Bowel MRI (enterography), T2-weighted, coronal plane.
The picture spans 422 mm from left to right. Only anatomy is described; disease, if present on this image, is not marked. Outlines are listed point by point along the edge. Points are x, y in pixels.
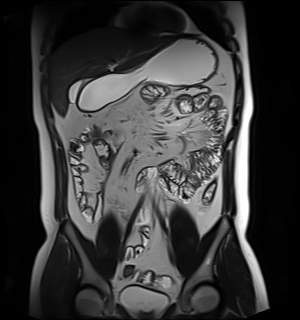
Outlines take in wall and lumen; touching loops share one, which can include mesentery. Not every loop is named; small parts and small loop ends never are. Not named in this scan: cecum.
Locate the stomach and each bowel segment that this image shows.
The stomach lies at outline 182,37 195,37 202,39 214,49 218,58 218,65 215,73 209,79 200,84 183,88 180,86 142,82 122,98 108,104 97,111 83,112 78,109 76,105 78,90 86,82 108,72 130,71 143,63 158,50.
The small intestine lies in 4 separate regions: outline 92,122 94,122 100,128 99,138 102,141 104,141 108,146 109,153 107,156 106,162 109,166 109,168 106,171 101,166 99,163 99,159 92,145 93,144 86,143 84,145 84,150 79,153 81,155 81,159 79,162 87,166 87,170 85,172 80,173 82,179 81,187 83,192 87,194 87,204 93,208 94,222 88,223 79,211 79,207 75,200 72,173 70,170 70,162 66,151 69,148 70,139 72,137 78,138 81,133; outline 143,225 147,225 150,228 148,243 144,247 142,252 136,257 126,260 124,257 126,247 142,243 141,233 139,231 139,229; outline 202,93 220,96 223,105 227,109 228,113 223,133 221,161 216,170 211,175 211,178 205,181 195,191 187,203 183,203 177,199 171,199 163,194 157,186 155,179 147,181 143,191 137,192 135,190 136,176 142,168 147,166 157,166 169,159 173,159 175,162 181,165 183,169 186,169 187,154 190,151 198,150 205,146 210,134 206,125 200,120 200,116 203,112 181,113 175,104 176,97 188,94 193,98; outline 147,84 157,84 166,86 169,89 169,93 165,96 158,97 154,102 150,104 146,103 140,95 140,90.
The ascending colon lies at outline 105,130 109,130 115,134 119,132 125,136 125,139 118,154 113,159 113,163 104,183 104,188 102,189 99,183 105,179 105,176 110,168 110,166 107,162 110,149 108,143 100,138 101,134.
The transverse colon lies at outline 195,85 207,86 212,90 212,91 210,93 206,92 198,93 193,97 192,97 188,93 182,94 178,96 176,96 174,94 177,90 190,88.
The descending colon occupies outline 215,178 216,179 216,188 212,201 208,205 203,205 201,203 201,196 207,186.
The sigmoid colon occupies outline 128,264 134,265 136,268 143,271 152,270 156,275 168,275 175,280 175,282 169,288 164,289 161,287 149,286 134,280 129,280 123,276 123,269 125,265.